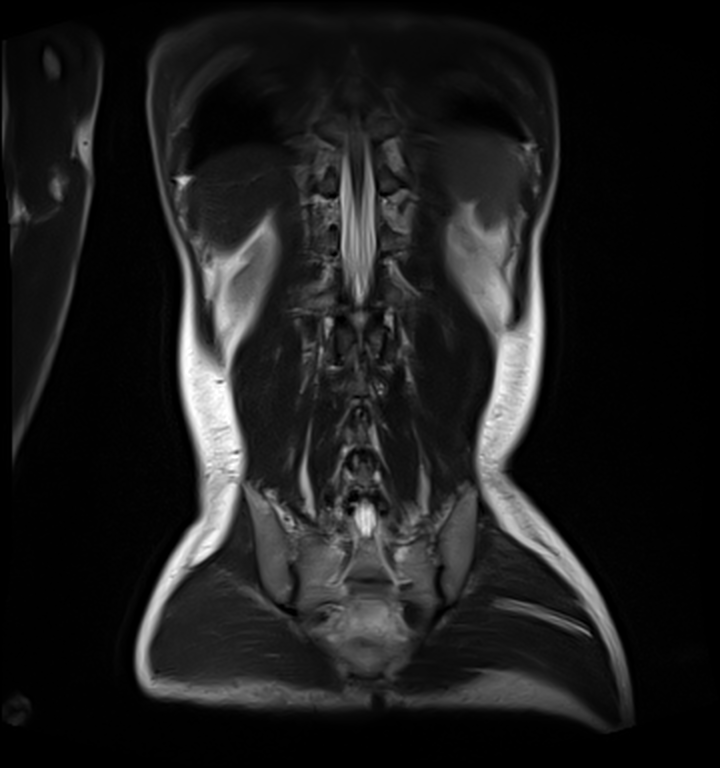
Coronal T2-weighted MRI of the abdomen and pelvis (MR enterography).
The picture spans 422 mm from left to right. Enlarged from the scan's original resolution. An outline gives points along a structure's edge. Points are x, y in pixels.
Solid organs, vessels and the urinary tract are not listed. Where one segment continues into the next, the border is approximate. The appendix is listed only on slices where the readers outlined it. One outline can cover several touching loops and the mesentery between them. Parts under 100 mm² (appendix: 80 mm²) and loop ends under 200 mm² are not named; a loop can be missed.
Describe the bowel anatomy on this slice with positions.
Seen on this image: the rectum.
The rectum lies at outline 368,602 385,604 391,614 391,631 379,643 362,643 354,635 352,622.